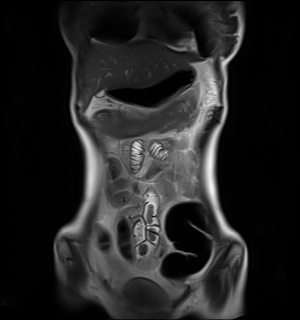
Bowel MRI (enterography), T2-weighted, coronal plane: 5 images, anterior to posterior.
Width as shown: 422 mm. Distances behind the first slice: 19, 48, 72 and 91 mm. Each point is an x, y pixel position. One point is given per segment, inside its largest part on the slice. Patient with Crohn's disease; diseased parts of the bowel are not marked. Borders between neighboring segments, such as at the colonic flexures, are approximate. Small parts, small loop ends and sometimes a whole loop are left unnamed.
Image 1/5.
Stomach (152, 96), small intestine (150, 199), cecum (104, 237), transverse colon (116, 124), sigmoid colon (175, 266).
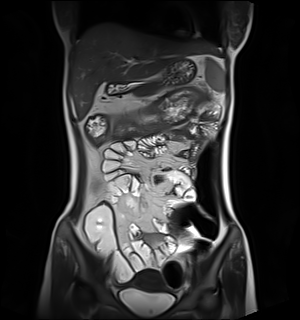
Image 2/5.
Stomach (181, 70), small intestine (191, 193), transverse colon (180, 106), descending colon (205, 191), sigmoid colon (185, 215).
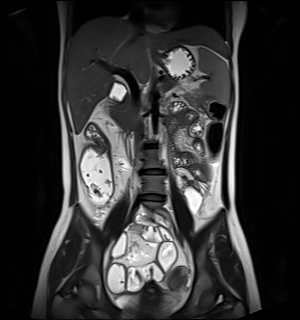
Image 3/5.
Stomach (178, 62), duodenum (118, 91), small intestine (194, 208), cecum (100, 212), ascending colon (95, 167), transverse colon (92, 131), descending colon (216, 111), sigmoid colon (178, 277).
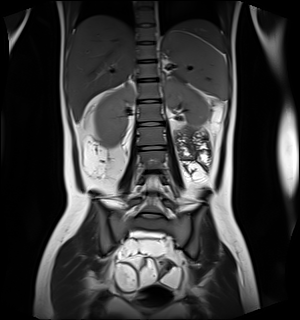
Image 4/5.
Small intestine (144, 250), ascending colon (95, 157), descending colon (217, 107), sigmoid colon (172, 277), rectum (154, 297).
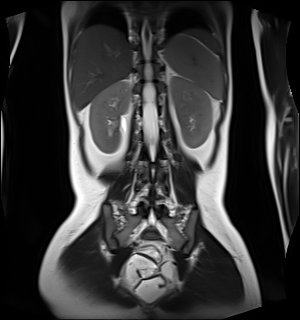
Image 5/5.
Small intestine (133, 259), sigmoid colon (166, 271), rectum (149, 290).
Summary: stomach (images 1, 2 and 3); duodenum (image 3); small intestine (images 1, 2, 3, 4 and 5); cecum (images 1 and 3); ascending colon (images 3 and 4); transverse colon (images 1, 2 and 3); descending colon (images 2, 3 and 4); sigmoid colon (images 1, 2, 3, 4 and 5); rectum (images 4 and 5).